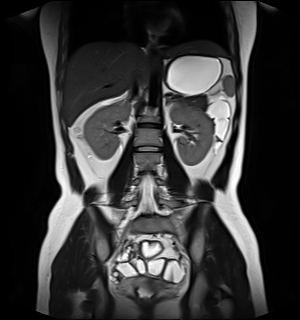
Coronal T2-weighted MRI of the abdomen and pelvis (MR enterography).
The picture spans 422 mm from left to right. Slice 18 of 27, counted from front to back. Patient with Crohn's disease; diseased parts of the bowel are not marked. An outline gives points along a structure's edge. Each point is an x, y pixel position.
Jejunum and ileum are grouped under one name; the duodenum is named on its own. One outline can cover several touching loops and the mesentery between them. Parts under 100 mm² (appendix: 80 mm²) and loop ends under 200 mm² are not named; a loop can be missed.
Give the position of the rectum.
Outline (140, 277) (150, 281) (152, 285) (155, 287) (155, 296) (147, 300) (142, 300) (136, 296) (134, 292) (134, 288) (136, 286) (134, 285) (133, 282).
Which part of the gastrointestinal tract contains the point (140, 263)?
Small intestine.
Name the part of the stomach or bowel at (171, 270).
Sigmoid colon.
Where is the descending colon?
Outline (220, 94) (223, 95) (229, 103) (230, 116) (226, 135) (217, 153) (214, 155) (210, 153) (214, 141) (213, 122) (206, 114) (206, 109) (209, 98).
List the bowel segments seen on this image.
This slice shows the stomach on the patient's left, the small intestine, the descending colon on the patient's left, the sigmoid colon and the rectum.